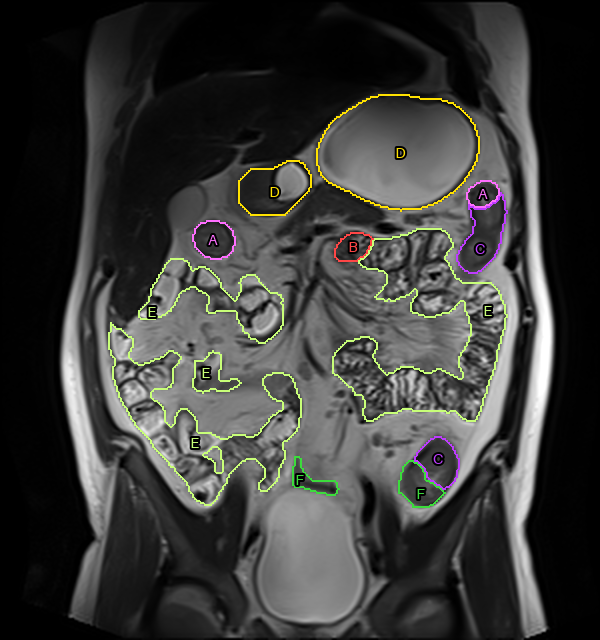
MR enterography, coronal T2-weighted HASTE, with regions outlined and lettered.
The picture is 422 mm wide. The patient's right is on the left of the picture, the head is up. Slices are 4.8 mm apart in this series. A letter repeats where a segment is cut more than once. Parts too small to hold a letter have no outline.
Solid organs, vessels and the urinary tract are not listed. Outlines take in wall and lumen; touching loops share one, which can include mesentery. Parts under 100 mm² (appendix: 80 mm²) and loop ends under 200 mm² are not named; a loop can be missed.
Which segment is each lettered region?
A: transverse colon
B: duodenum
C: descending colon
D: stomach
E: jejunum/ileum
F: sigmoid colon